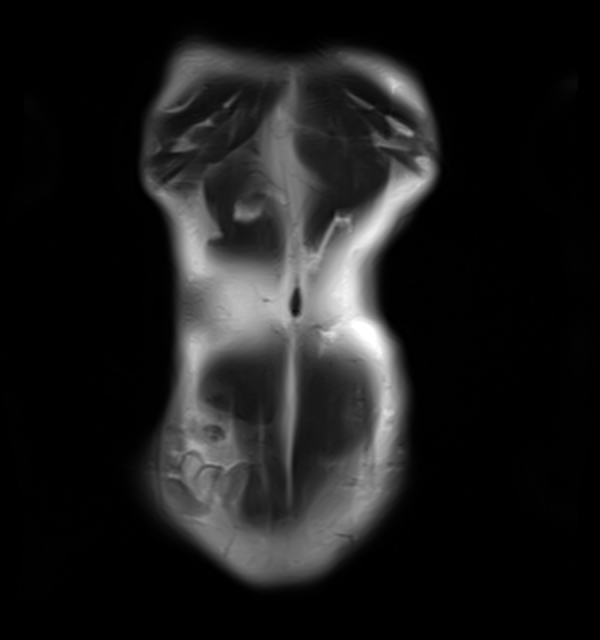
Magnetic resonance enterography at 3 T, coronal T2 HASTE.
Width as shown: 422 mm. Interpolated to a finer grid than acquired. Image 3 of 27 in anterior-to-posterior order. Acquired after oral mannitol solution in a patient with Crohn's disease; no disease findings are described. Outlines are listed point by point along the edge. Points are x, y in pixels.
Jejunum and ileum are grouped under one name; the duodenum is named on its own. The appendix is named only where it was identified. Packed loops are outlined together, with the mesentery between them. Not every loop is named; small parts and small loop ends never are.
This slice shows the stomach and the small intestine (jejunum and ileum) to the right of the midline.
The stomach is seen at outline (300, 138) (311, 140) (319, 150) (323, 162) (321, 171) (310, 169) (302, 161) (298, 153).
The small intestine (jejunum and ileum) occupies outline (184, 448) (197, 450) (204, 464) (219, 464) (224, 474) (229, 474) (236, 462) (249, 462) (249, 489) (241, 501) (233, 507) (226, 507) (221, 493) (212, 493) (211, 499) (196, 495) (182, 477).